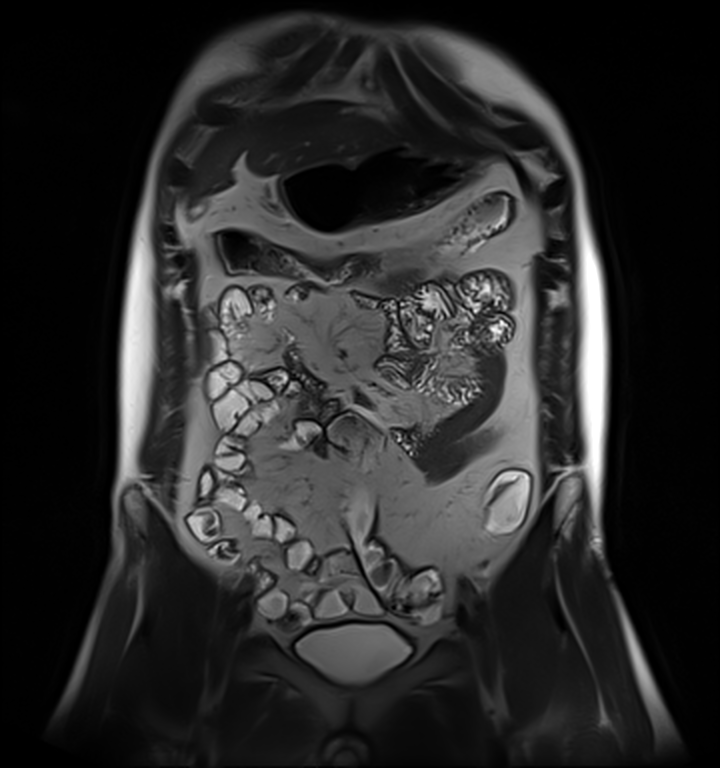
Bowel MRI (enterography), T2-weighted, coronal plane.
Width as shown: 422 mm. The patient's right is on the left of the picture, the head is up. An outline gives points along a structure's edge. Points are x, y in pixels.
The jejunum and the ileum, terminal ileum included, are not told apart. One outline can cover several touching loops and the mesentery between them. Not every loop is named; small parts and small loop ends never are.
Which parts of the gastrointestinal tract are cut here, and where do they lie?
The stomach occupies outline (392, 142) (413, 144) (434, 154) (473, 156) (477, 177) (421, 213) (333, 235) (304, 227) (280, 201) (276, 186) (282, 176) (326, 158) (353, 156).
Small bowel, 3 separate parts: outline (230, 284) (265, 284) (277, 298) (271, 321) (254, 313) (247, 320) (243, 337) (229, 342) (231, 357) (246, 370) (281, 366) (288, 336) (293, 336) (307, 369) (327, 384) (330, 396) (343, 404) (343, 409) (325, 422) (323, 435) (329, 449) (325, 457) (320, 457) (311, 449) (290, 453) (280, 447) (280, 440) (288, 435) (292, 420) (298, 415) (296, 400) (280, 397) (279, 415) (247, 440) (245, 451) (253, 471) (241, 483) (264, 510) (287, 514) (299, 535) (311, 540) (316, 552) (323, 554) (349, 542) (365, 583) (385, 608) (381, 615) (346, 615) (297, 629) (270, 623) (254, 607) (244, 568) (248, 560) (259, 558) (277, 574) (279, 587) (295, 596) (302, 576) (284, 565) (282, 548) (271, 539) (256, 539) (237, 511) (218, 503) (215, 509) (223, 522) (223, 535) (237, 540) (241, 552) (241, 561) (230, 567) (210, 557) (184, 525) (184, 516) (194, 505) (198, 472) (212, 459) (214, 444) (220, 437) (202, 393) (202, 380) (210, 367) (210, 322) (204, 312); outline (298, 280) (303, 280) (316, 288) (327, 289) (325, 291) (314, 291) (307, 299) (299, 303) (292, 303) (284, 297) (284, 290); outline (480, 268) (501, 270) (515, 286) (511, 312) (515, 335) (505, 346) (503, 397) (483, 424) (497, 434) (497, 443) (451, 479) (430, 483) (396, 445) (390, 428) (419, 424) (424, 430) (431, 430) (452, 408) (413, 389) (400, 389) (374, 369) (374, 360) (384, 351) (386, 316) (375, 309) (360, 309) (352, 301) (350, 290) (371, 292) (374, 280) (400, 270) (417, 270) (424, 280) (431, 280) (440, 276) (459, 278), not counting the area inside outline (444, 358) (467, 360) (471, 364) (471, 369) (467, 373) (446, 373) (442, 371) (442, 360).
The transverse colon lies at outline (490, 190) (507, 190) (517, 200) (517, 215) (503, 233) (453, 261) (384, 271) (371, 279) (339, 287) (316, 287) (303, 279) (259, 273) (226, 275) (210, 241) (214, 230) (237, 226) (320, 260) (358, 250) (383, 250) (431, 234).
The descending colon appears in 2 parts: outline (424, 566) (439, 568) (445, 580) (445, 613) (437, 623) (427, 627) (404, 619) (404, 596) (414, 576); outline (506, 468) (527, 470) (533, 478) (533, 491) (523, 525) (509, 535) (494, 535) (484, 529) (486, 490) (492, 478).
The sigmoid colon lies in 2 separate regions: outline (346, 408) (363, 414) (385, 436) (383, 451) (367, 471) (348, 461) (326, 441) (326, 422); outline (356, 488) (371, 490) (377, 500) (379, 515) (375, 533) (404, 564) (410, 568) (423, 566) (413, 576) (403, 596) (403, 619) (382, 605) (358, 567) (342, 509) (344, 500).